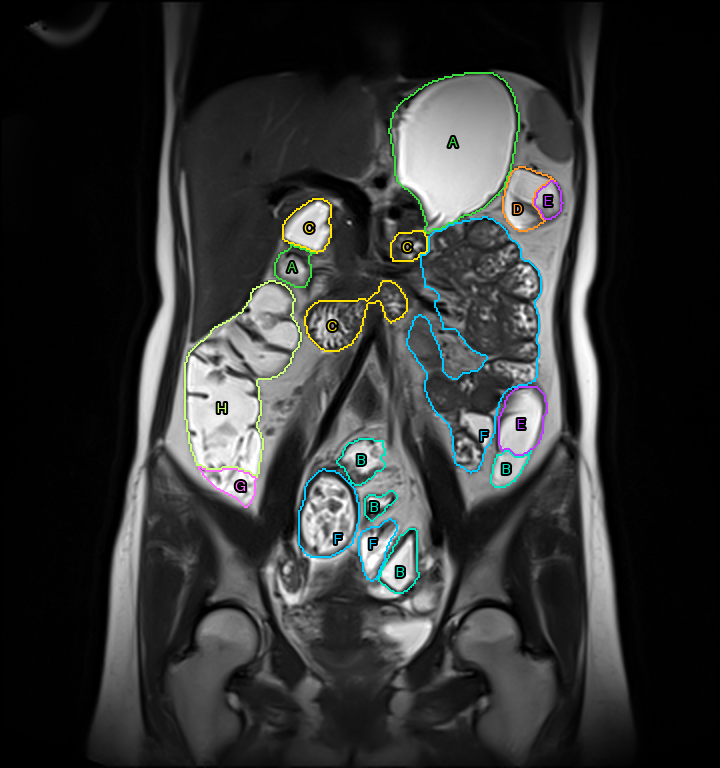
Magnetic resonance enterography at 3 T, coronal T2 HASTE, with regions outlined and lettered.
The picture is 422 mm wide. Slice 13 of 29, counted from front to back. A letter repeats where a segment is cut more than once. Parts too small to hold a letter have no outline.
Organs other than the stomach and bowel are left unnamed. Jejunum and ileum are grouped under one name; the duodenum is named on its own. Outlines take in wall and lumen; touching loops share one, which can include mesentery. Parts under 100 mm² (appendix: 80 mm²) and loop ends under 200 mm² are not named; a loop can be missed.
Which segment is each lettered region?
A: stomach
B: sigmoid colon
C: duodenum
D: transverse colon
E: descending colon
F: small intestine (jejunum and ileum)
G: cecum
H: ascending colon